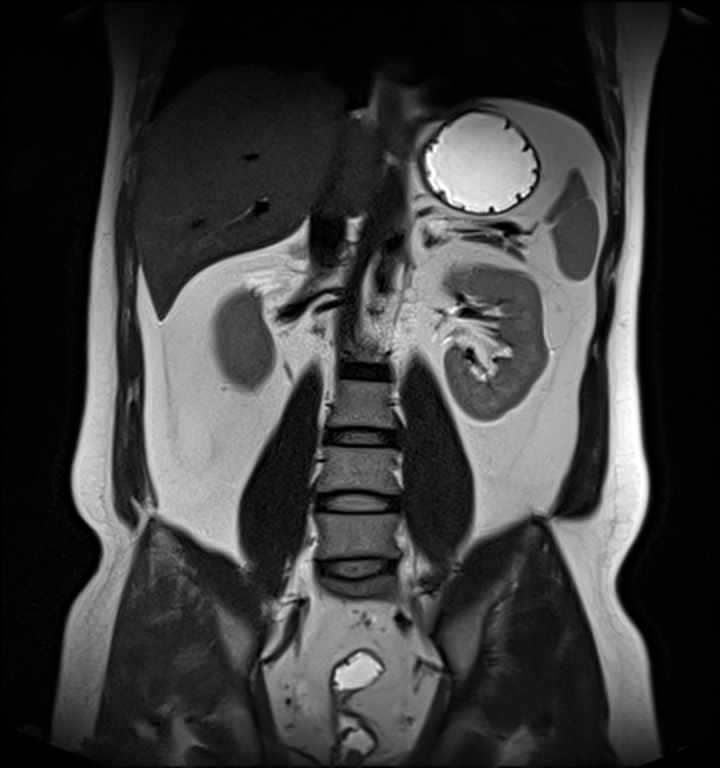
Magnetic resonance enterography at 3 T, coronal T2 HASTE.
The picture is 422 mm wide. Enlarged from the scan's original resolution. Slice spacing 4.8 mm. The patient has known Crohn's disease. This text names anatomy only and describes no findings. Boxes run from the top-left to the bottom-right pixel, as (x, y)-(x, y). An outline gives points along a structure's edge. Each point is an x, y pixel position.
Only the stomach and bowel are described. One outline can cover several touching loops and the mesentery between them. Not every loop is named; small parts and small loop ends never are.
The stomach occupies box (416, 108)-(541, 215).
The duodenum occupies box (246, 264)-(283, 311).
The sigmoid colon occupies box (330, 648)-(385, 693).
The rectum occupies outline (328, 682) (351, 694) (345, 705) (359, 712) (379, 738) (375, 753) (357, 767) (336, 767) (332, 763) (330, 750) (334, 745) (334, 734) (330, 729) (332, 698).